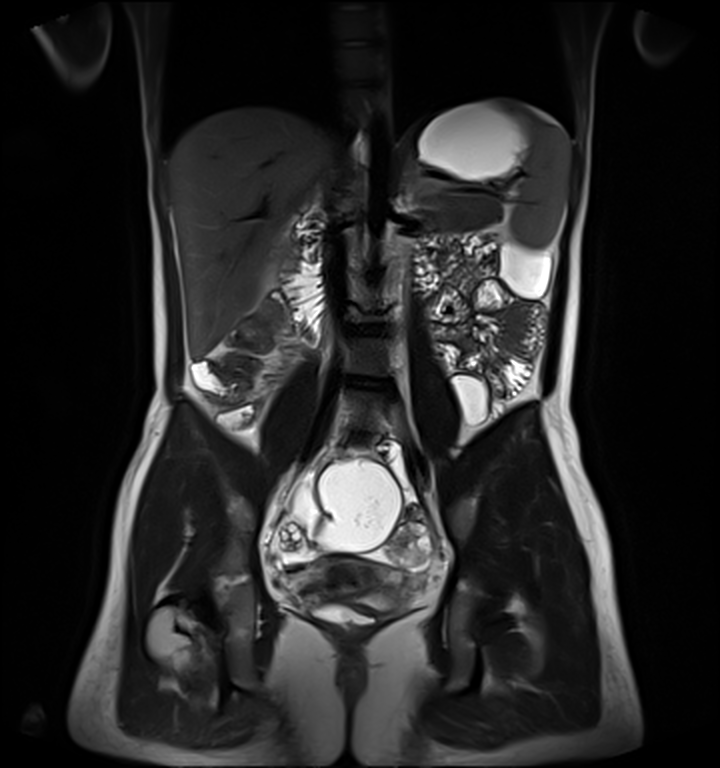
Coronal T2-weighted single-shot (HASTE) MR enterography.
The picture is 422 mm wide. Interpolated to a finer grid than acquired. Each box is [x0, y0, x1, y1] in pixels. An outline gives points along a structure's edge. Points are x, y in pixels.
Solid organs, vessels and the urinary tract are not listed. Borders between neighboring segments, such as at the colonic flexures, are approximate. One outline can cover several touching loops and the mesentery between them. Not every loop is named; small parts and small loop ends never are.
This slice shows the stomach on the patient's left, the duodenum on the patient's right, the small intestine on both sides of the midline, the cecum on the patient's right, the ascending colon on the patient's right, the descending colon on the patient's left, the sigmoid colon and the rectum.
The stomach occupies box [414, 100, 531, 185].
The duodenum lies at box [274, 202, 327, 347].
Small intestine, 3 separate parts: box [286, 472, 319, 535]; outline 384,434 395,436 403,446 407,477 417,496 415,509 406,505 404,488 398,476 374,449; box [412, 232, 543, 401].
Cecum: outline 248,392 247,401 255,408 255,419 249,427 230,431 216,423 216,414 224,408 212,405 206,398 237,400.
Ascending colon: outline 268,290 279,292 283,298 285,327 277,334 271,353 259,360 261,369 255,387 237,399 198,395 192,387 190,362 202,354 225,354 228,334 244,316 254,313.
The descending colon appears in 2 parts: box [448, 372, 493, 425]; box [498, 244, 553, 301].
The sigmoid colon is seen at outline 338,456 371,456 387,464 397,476 405,501 401,517 385,543 385,535 354,525 326,529 317,538 319,547 316,545 314,528 320,510 314,497 314,476 328,460.
The rectum appears in 2 parts: outline 384,584 395,584 403,590 399,605 391,613 376,613 375,623 367,627 346,631 310,615 310,610 318,604 335,602 340,596 381,588; outline 354,526 369,528 385,536 385,541 377,549 363,553 332,553 320,549 318,538 326,530 345,530.